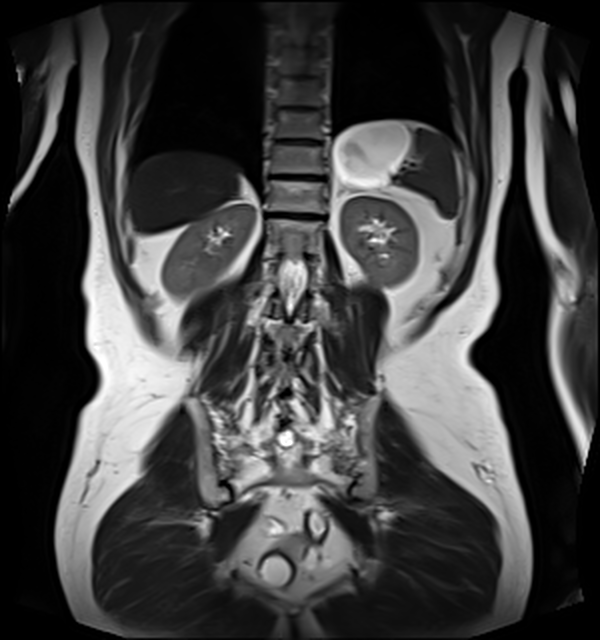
Coronal T2-weighted MRI of the abdomen and pelvis (MR enterography).
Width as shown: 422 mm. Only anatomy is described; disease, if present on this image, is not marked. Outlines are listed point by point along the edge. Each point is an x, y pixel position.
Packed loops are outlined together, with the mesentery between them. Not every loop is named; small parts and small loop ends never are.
Seen on this image: the stomach to the left of the midline, the sigmoid colon and the rectum.
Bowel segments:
- Stomach: outline 370,120 403,122 411,134 411,147 405,163 387,185 356,189 342,183 334,173 332,142 346,128
- Sigmoid colon: outline 310,508 327,514 333,520 333,527 327,533 312,533 302,525 302,516
- Rectum: outline 304,528 312,534 327,534 327,537 321,545 307,548 301,563 295,566 293,581 285,589 264,583 256,571 262,552 288,534 301,534